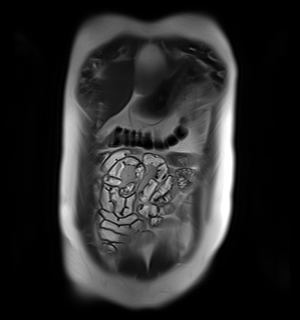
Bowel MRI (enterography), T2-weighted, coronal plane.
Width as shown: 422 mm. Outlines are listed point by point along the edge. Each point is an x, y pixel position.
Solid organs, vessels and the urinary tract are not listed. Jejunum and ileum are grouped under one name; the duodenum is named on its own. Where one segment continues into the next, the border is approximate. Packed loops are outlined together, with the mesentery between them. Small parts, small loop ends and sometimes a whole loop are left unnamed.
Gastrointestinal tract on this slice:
- Stomach: outline 185,63 194,64 203,79 199,82 186,84 179,90 173,91 168,100 170,106 168,110 160,116 145,116 134,111 133,105 139,98 151,94 165,79 171,77
- Small intestine: outline 121,148 139,150 140,152 138,154 133,155 140,160 144,153 157,154 165,159 166,155 170,152 193,154 196,158 196,161 189,167 193,169 195,172 190,179 189,186 184,190 178,189 171,200 174,210 164,216 165,218 173,217 177,220 155,227 151,227 147,223 146,228 152,232 152,237 144,238 138,233 131,233 129,240 124,248 114,253 108,253 102,249 102,240 98,235 99,226 96,220 101,189 99,181 104,174 100,169 100,154, excluding the area inside outline 149,165 155,168 155,173 152,177 147,180 146,183 137,194 136,190 138,185 135,181 129,181 123,186 120,186 122,183 121,175 126,166 133,167 134,176 138,181 144,177 146,172 146,166
- Transverse colon: outline 185,117 187,117 188,119 183,124 183,126 187,130 187,135 176,144 163,150 157,150 153,148 145,149 139,146 120,145 116,147 107,147 103,145 103,141 106,136 117,126 129,130 140,131 142,133 149,132 153,139 158,138 163,140 168,135 173,133 174,129 177,126 182,125 181,121